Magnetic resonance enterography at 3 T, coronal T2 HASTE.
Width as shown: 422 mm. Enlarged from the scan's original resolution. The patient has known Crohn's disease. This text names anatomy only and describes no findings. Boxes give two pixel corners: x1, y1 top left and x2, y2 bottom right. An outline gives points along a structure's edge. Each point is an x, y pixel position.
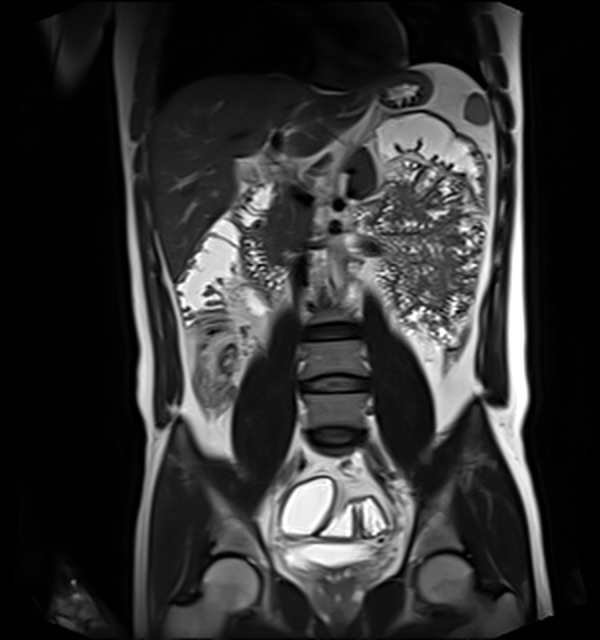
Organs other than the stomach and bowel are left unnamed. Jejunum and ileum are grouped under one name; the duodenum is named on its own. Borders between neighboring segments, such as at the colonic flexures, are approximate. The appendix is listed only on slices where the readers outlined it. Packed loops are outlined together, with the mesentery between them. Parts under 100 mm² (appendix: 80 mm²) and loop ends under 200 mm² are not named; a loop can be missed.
This slice shows the stomach on the left side, the duodenum on both sides, the small intestine on both sides, the cecum on the right side, the ascending colon on the right side, the transverse colon on the left side, the descending colon on the left side and the sigmoid colon.
Bowel segments:
- Stomach: box x1=378 y1=70 x2=433 y2=109
- Duodenum: outline 260,180 273,180 275,193 259,230 259,243 263,253 276,266 287,270 291,284 289,301 276,299 259,283 248,281 242,275 240,242 244,230 232,217 232,208 236,200; outline 374,198 381,200 383,209 375,218 371,233 352,233 350,226 358,219 352,211 354,204 363,204
- Small intestine: box x1=216 y1=342 x2=239 y2=375; box x1=372 y1=158 x2=487 y2=355
- Cecum: outline 202,348 219,350 215,369 218,374 229,376 233,384 231,395 215,407 202,407 190,389 190,376 196,365 196,354
- Ascending colon: outline 228,210 243,230 233,277 221,286 225,311 233,320 233,327 209,331 198,331 195,327 186,329 176,305 174,286 188,269 188,260 196,255 210,228
- Transverse colon: box x1=376 y1=110 x2=455 y2=159
- Descending colon: outline 458,132 471,136 477,142 477,147 483,152 483,159 489,166 487,215 470,199 470,190 462,183 461,177 446,173 443,167 430,161; outline 466,326 471,326 467,347 461,354 461,359 444,373 442,352 446,346 455,346 458,343 458,336
- Sigmoid colon: box x1=278 y1=476 x2=389 y2=541